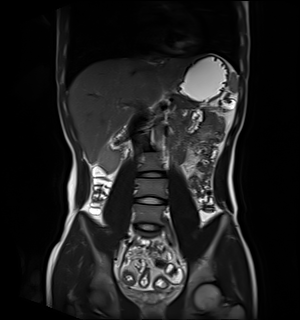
Coronal T2-weighted single-shot (HASTE) MR enterography.
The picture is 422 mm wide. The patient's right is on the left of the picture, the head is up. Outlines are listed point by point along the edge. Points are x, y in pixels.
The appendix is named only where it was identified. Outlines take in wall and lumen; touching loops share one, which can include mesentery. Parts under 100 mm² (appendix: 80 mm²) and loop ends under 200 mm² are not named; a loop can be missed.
This slice shows the stomach to the left of the midline, the duodenum on both sides of the midline, the small intestine on both sides of the midline, the ascending colon to the right of the midline, the transverse colon to the left of the midline and the sigmoid colon.
The stomach occupies outline 207,55 216,56 226,64 228,68 228,79 226,86 218,97 211,99 207,102 196,102 180,94 177,88 178,84 182,80 187,67 197,59.
The duodenum lies in 2 separate regions: outline 128,121 129,124 126,134 126,140 123,141 121,144 124,145 125,143 128,142 130,143 131,146 128,149 130,151 129,155 126,158 122,158 121,156 124,150 123,146 118,141 112,140 122,125; outline 169,112 174,112 179,117 179,120 172,123 171,125 168,120.
The small intestine appears in 4 parts: outline 137,237 147,238 153,244 159,245 163,247 166,251 170,252 171,258 168,261 173,263 175,266 172,263 167,263 167,261 165,259 165,252 162,253 160,256 155,258 155,260 157,262 156,266 154,263 154,259 145,250 140,251 138,249 133,249 130,255 130,262 128,264 123,264 122,259 124,253 129,248 136,244; outline 139,258 144,259 149,268 149,285 147,288 141,288 136,283 134,286 131,286 125,281 123,276 123,272 127,270 132,274 135,281 138,281 140,274 135,266 135,262; outline 158,276 163,276 165,278 166,277 165,278 167,281 167,287 162,289 156,287 154,289 151,289 153,280; outline 196,107 207,108 224,120 224,136 217,146 217,154 210,176 211,196 207,198 204,204 200,203 192,193 183,173 183,166 194,166 200,159 200,157 195,154 193,147 188,146 184,151 185,157 182,163 178,164 178,160 172,155 172,152 170,151 169,146 166,143 167,136 171,133 176,132 171,127 172,124 182,124 181,117 178,112 179,109.
The ascending colon occupies outline 96,163 110,172 113,179 109,192 102,205 102,210 97,215 91,215 88,212 92,185 91,168 92,165.
The transverse colon occupies outline 224,91 228,91 231,93 236,101 234,108 225,112 211,107 208,104 208,102 218,98.
Sigmoid colon, 2 separate parts: outline 157,257 164,259 167,264 172,264 176,268 180,268 182,270 183,278 180,283 173,284 169,282 168,285 167,279 163,275 159,275 163,275 166,278 168,276 165,274 164,268 157,266; outline 205,204 213,204 214,211 213,214 205,222 201,223 198,210.